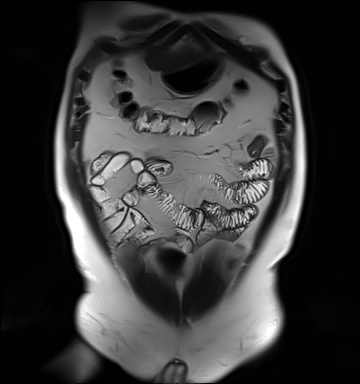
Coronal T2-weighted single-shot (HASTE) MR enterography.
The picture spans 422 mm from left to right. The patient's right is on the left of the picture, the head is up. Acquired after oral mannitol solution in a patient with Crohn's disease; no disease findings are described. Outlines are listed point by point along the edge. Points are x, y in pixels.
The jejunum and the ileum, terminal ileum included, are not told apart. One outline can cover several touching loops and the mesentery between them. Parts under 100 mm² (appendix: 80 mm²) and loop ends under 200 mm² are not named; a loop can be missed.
The stomach is seen at outline (219, 52) (226, 55) (225, 67) (217, 81) (202, 93) (176, 93) (160, 80) (160, 74) (163, 71) (180, 69) (188, 63).
The jejunum/ileum appears in 2 parts: outline (269, 147) (273, 148) (275, 160) (273, 175) (268, 181) (269, 191) (264, 198) (254, 203) (260, 209) (258, 215) (247, 225) (247, 228) (235, 241) (214, 238) (192, 253) (184, 251) (175, 243) (175, 232) (169, 217) (160, 210) (156, 199) (146, 193) (135, 205) (155, 228) (156, 232) (144, 242) (138, 241) (140, 244) (127, 247) (116, 247) (110, 242) (109, 232) (102, 226) (99, 220) (95, 201) (90, 191) (92, 176) (90, 173) (90, 163) (100, 154) (105, 152) (115, 154) (122, 150) (126, 150) (135, 158) (139, 157) (144, 161) (149, 161) (153, 158) (169, 161) (173, 166) (172, 171) (167, 175) (158, 176) (156, 181) (161, 185) (165, 193) (170, 193) (174, 197) (176, 202) (189, 205) (195, 210) (197, 204) (202, 200) (214, 201) (226, 207) (235, 207) (217, 193) (207, 180) (208, 175) (213, 171) (217, 171) (225, 175) (231, 181) (246, 180) (247, 178) (239, 171) (240, 163) (245, 159) (266, 160) (263, 157) (263, 154), minus the area inside outline (128, 163) (130, 169) (138, 177) (126, 192) (123, 192) (119, 197) (114, 197) (105, 189) (106, 180) (112, 179) (114, 175); outline (258, 133) (261, 133) (266, 137) (267, 144) (261, 153) (250, 154) (246, 150) (246, 144) (250, 142) (253, 137).
The transverse colon lies in 2 separate regions: outline (116, 59) (119, 59) (123, 63) (122, 69) (131, 78) (132, 95) (140, 105) (147, 106) (155, 111) (162, 111) (167, 115) (179, 115) (182, 118) (192, 111) (197, 103) (204, 99) (212, 99) (218, 100) (222, 104) (223, 109) (226, 111) (225, 116) (219, 124) (213, 125) (205, 132) (191, 136) (166, 135) (143, 131) (137, 133) (133, 129) (133, 124) (127, 120) (122, 120) (118, 116) (119, 112) (110, 104) (110, 100) (114, 96) (111, 94) (114, 85) (107, 78) (107, 74) (112, 68) (110, 63); outline (236, 78) (244, 78) (251, 85) (250, 92) (247, 95) (234, 95) (234, 92) (231, 88) (233, 81).
The sigmoid colon occupies outline (160, 248) (174, 248) (186, 253) (186, 259) (179, 271) (168, 273) (158, 263) (156, 251).